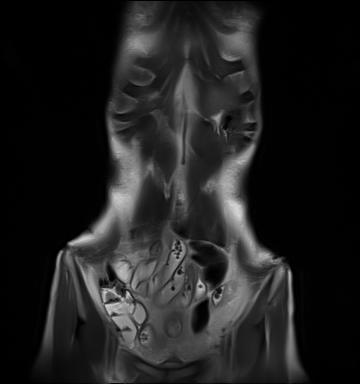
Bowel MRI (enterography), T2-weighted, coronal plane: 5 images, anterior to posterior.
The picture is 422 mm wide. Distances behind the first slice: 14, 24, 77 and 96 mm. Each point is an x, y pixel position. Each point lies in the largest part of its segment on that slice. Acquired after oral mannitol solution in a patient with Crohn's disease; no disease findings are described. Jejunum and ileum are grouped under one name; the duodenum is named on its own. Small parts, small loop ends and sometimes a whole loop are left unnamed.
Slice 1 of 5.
Stomach (205, 129), jejunum/ileum (121, 271), cecum (129, 316), ascending colon (110, 296), sigmoid colon (214, 262).
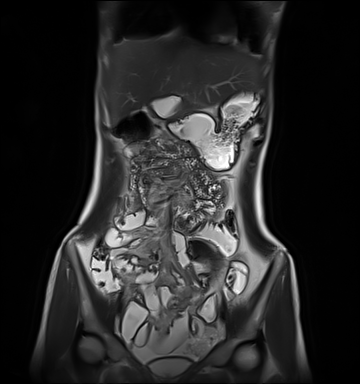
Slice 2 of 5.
Stomach (218, 142), jejunum/ileum (112, 242), cecum (133, 315), ascending colon (105, 278), transverse colon (225, 236), sigmoid colon (236, 279).
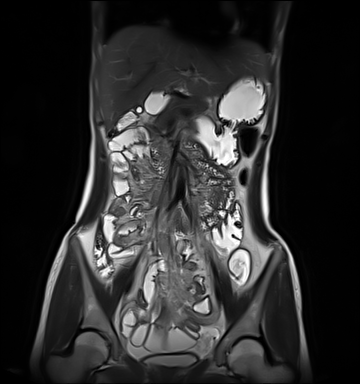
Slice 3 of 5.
Stomach (244, 101), duodenum (156, 100), jejunum/ileum (119, 192), cecum (138, 312), ascending colon (104, 263), transverse colon (225, 241), descending colon (248, 137), sigmoid colon (240, 269).
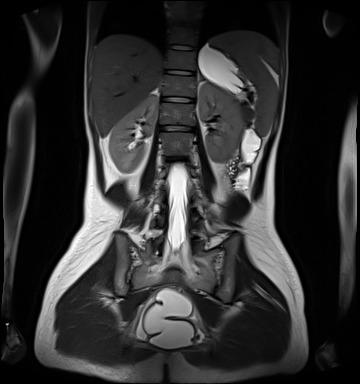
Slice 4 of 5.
Stomach (214, 65), jejunum/ileum (233, 165), descending colon (251, 143), sigmoid colon (166, 294), rectum (166, 326).
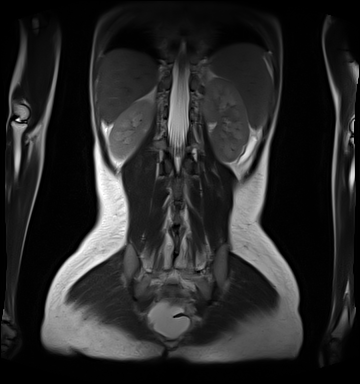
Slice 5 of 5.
Descending colon (252, 142), rectum (168, 319).
Course from stomach to rectum: stomach (slices 1, 2, 3 and 4); duodenum (slice 3); jejunum/ileum (slices 1, 2, 3 and 4); cecum (slices 1, 2 and 3); ascending colon (slices 1, 2 and 3); transverse colon (slices 2 and 3); descending colon (slices 3, 4 and 5); sigmoid colon (slices 1, 2, 3 and 4); rectum (slices 4 and 5).